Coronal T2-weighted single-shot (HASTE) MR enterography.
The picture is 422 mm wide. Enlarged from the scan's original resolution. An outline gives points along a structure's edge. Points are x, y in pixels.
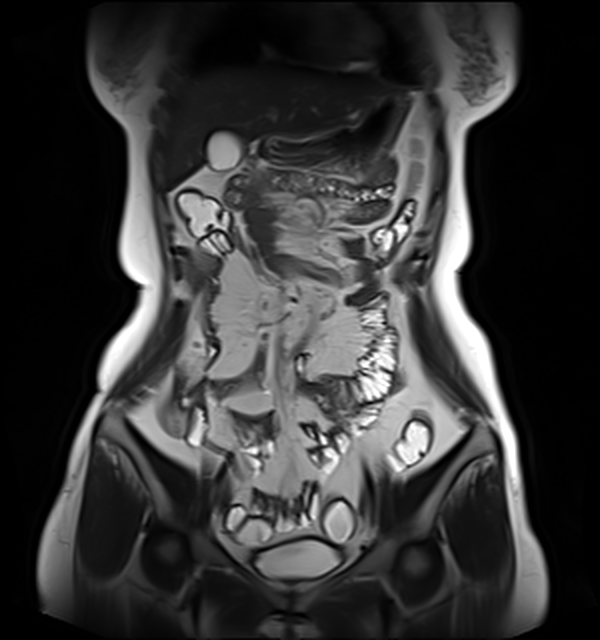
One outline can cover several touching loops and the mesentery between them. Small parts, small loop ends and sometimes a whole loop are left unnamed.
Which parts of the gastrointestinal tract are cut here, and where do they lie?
The stomach occupies outline 396,94 411,96 413,103 387,157 363,175 320,175 313,171 272,167 256,157 260,140 266,136 303,134 344,120 355,120.
The jejunum/ileum lies in 5 separate regions: outline 264,330 271,332 265,368 267,373 263,378 265,391 228,395 219,401 206,395 205,417 209,427 199,447 190,447 184,439 190,426 188,414 182,409 182,396 187,396 190,388 204,376 209,376 212,380 239,376 250,365 254,346 260,332; outline 212,230 225,232 233,244 233,251 227,257 217,256 223,262 217,276 221,291 213,298 211,315 217,326 217,337 223,342 223,349 211,369 206,371 206,346 202,343 202,330 194,313 198,294 204,289 202,282 196,277 198,270 202,269 196,259 198,252 202,250 196,242 200,236; outline 388,158 395,160 399,173 395,178 395,193 389,196 393,205 379,221 334,229 332,220 326,217 326,210 336,199 331,195 306,197 301,191 264,191 259,194 269,200 271,209 277,214 275,221 267,224 279,230 279,237 273,242 274,254 287,254 312,266 339,272 352,264 338,249 338,238 361,236 367,242 363,255 377,266 377,291 391,294 383,321 399,334 395,342 399,361 393,367 405,372 405,383 399,393 385,400 371,427 351,440 337,467 324,471 313,461 308,461 306,450 320,444 304,435 300,424 315,422 326,430 342,424 328,419 320,411 317,401 296,389 294,356 302,352 311,354 307,374 310,382 315,382 322,374 353,376 360,369 356,360 370,351 368,344 376,336 362,325 366,312 344,305 342,298 348,292 363,288 362,280 334,287 297,275 272,275 258,255 260,242 248,239 244,231 246,224 242,216 246,208 232,209 224,203 222,196 228,189 226,180 230,176 247,176 258,170 295,170 328,180 349,180 357,186; outline 304,480 315,480 321,486 317,517 310,519 307,527 294,529 291,533 276,533 265,545 236,543 224,531 222,510 226,506 241,504 246,516 256,513 250,505 254,486 285,498 291,506 294,498 300,495; outline 228,408 248,416 261,416 264,412 273,410 279,416 281,431 275,436 277,447 263,460 265,471 259,477 252,475 248,460 244,459 240,451 242,440.
Appendix: outline 206,438 210,442 215,442 218,446 221,446 226,452 229,452 229,457 218,457 215,453 200,447 200,444.
The cecum is seen at outline 174,382 183,390 181,409 187,414 187,429 181,439 172,437 156,419 156,410 172,397.
The transverse colon appears in 2 parts: outline 188,186 201,190 202,194 219,198 223,207 235,214 233,221 237,226 237,235 246,248 253,250 261,269 271,278 269,285 256,277 252,266 240,255 240,248 234,245 227,231 212,229 199,237 190,235 186,224 180,221 174,209 174,198 178,190; outline 412,160 421,164 421,175 415,194 417,211 413,216 411,235 399,246 397,253 385,267 378,267 374,259 376,252 368,234 370,230 387,224 396,215 404,199 406,172.
The sigmoid colon lies in 2 separate regions: outline 338,494 355,508 355,533 343,543 332,541 320,527 322,508; outline 412,410 423,410 431,420 433,445 417,465 408,467 403,473 394,473 386,463 386,454 392,451 392,444 400,437 400,430.